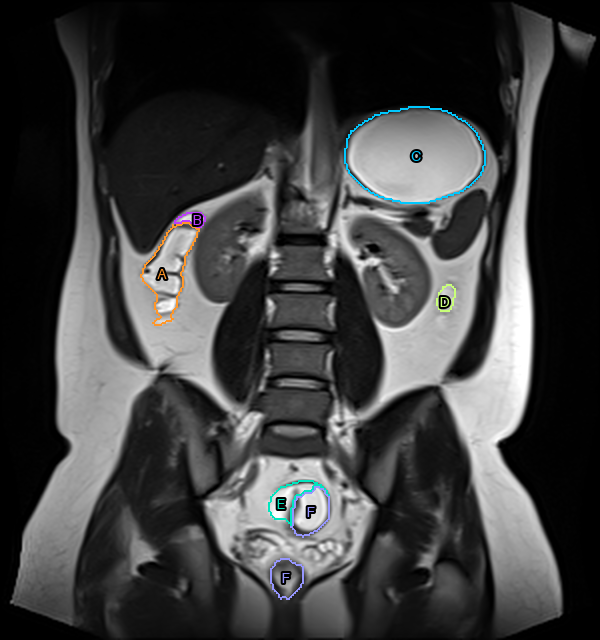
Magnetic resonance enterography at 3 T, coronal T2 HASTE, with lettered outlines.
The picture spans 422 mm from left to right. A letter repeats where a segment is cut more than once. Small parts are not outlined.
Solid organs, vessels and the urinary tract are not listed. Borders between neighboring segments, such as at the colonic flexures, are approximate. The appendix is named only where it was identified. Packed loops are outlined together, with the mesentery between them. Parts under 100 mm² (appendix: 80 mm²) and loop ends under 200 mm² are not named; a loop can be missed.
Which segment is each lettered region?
A: ascending colon
B: transverse colon
C: stomach
D: descending colon
E: sigmoid colon
F: rectum